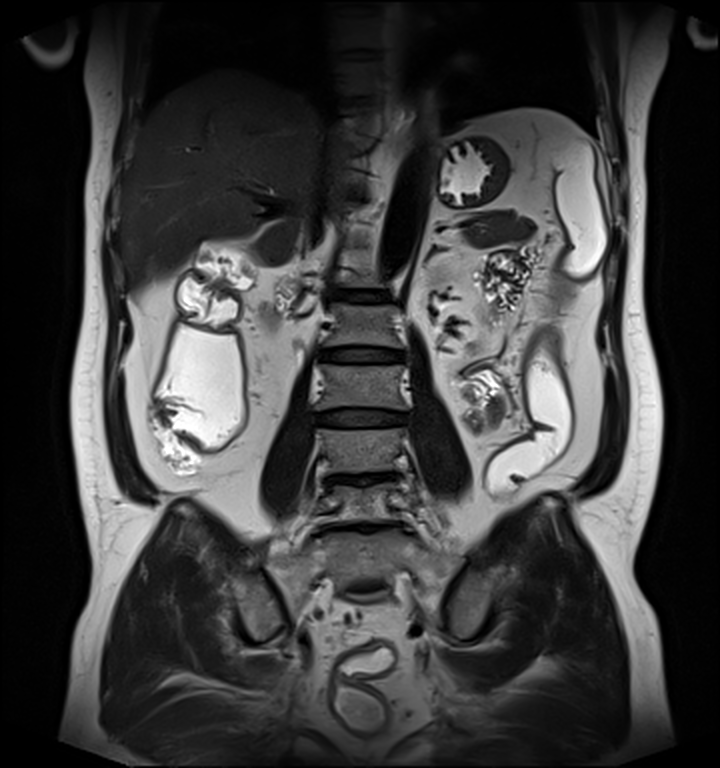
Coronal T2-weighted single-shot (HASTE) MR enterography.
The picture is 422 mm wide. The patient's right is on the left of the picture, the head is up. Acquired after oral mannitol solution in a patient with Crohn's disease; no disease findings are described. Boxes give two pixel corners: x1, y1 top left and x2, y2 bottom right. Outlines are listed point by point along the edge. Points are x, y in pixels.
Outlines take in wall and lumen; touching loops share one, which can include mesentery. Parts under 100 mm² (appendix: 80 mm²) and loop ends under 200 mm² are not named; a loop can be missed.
Seen on this image: the stomach on the left side, the duodenum on the right side, the small intestine (jejunum and ileum) on the left side, the ascending colon on the right side, the descending colon on the left side and the rectum.
The stomach is seen at box x1=436 y1=136 x2=511 y2=209.
The duodenum lies at box x1=272 y1=276 x2=297 y2=321.
The small intestine (jejunum and ileum) lies in 2 separate regions: box x1=456 y1=360 x2=517 y2=435; outline 528,222 535,226 538,236 553,234 559,243 547,260 545,271 537,276 535,291 525,294 521,309 501,319 490,319 482,294 472,281 472,272 482,263 490,244 523,236.
The ascending colon is seen at box x1=150 y1=238 x2=255 y2=477.
The descending colon lies in 2 separate regions: outline 542,326 555,328 561,338 559,353 575,406 575,435 557,463 526,481 509,499 496,501 482,489 482,466 498,446 528,429 522,405 520,362 526,346; box x1=544 y1=128 x2=609 y2=305.
The rectum is seen at box x1=328 y1=640 x2=399 y2=739.